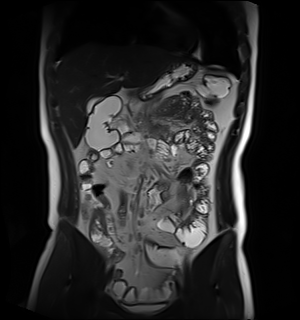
Bowel MRI (enterography), T2-weighted, coronal plane.
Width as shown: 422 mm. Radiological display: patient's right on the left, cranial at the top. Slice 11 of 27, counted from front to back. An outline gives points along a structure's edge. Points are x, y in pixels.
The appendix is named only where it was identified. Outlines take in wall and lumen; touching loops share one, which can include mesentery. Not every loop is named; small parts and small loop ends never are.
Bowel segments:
- Stomach: outline 186,58 193,59 197,62 197,71 191,78 165,89 147,101 141,101 135,97 129,97 127,93 128,90 136,90 140,87 152,83 162,73 169,69 172,62
- Small intestine: outline 184,90 191,92 199,99 204,109 210,110 213,113 214,121 218,127 214,142 215,148 212,153 212,158 208,162 209,171 204,178 205,182 209,186 208,197 210,201 210,210 207,219 207,235 202,245 193,249 186,249 182,248 176,242 170,233 156,227 155,222 159,218 171,212 174,212 176,214 181,212 181,209 177,203 177,192 180,183 176,177 181,170 190,167 196,157 194,154 189,153 183,145 181,145 175,155 173,156 170,154 166,157 163,157 159,153 152,150 145,141 143,141 138,151 125,151 119,155 115,155 111,167 108,167 105,159 101,157 93,163 94,170 91,174 92,183 106,184 103,193 110,203 110,208 104,209 103,212 107,224 112,224 114,227 114,232 111,233 110,236 114,244 124,252 124,256 121,260 115,263 107,256 106,252 94,243 89,237 89,224 92,212 94,208 100,206 101,203 92,194 90,199 86,199 86,193 80,189 78,163 80,160 86,157 89,150 92,149 98,152 104,149 108,149 118,143 127,133 138,130 137,127 138,121 149,121 152,123 168,125 169,129 173,132 189,129 191,123 186,124 178,120 156,114 156,109 165,98 176,95, minus the area inside outline 193,176 193,190 195,193 195,195 197,196 196,199 195,199 192,203 192,204 194,205 195,206 192,210 190,215 188,217 183,219 180,222 181,226 180,226 180,220 181,219 181,218 179,216 188,210 189,205 190,204 190,202 189,201 188,198 192,197 192,196 190,193 190,190 189,189 187,191 185,190 185,188 188,184 188,183 186,181 185,181 185,180 187,180 190,178 192,178; outline 116,269 122,270 121,279 125,280 129,286 137,288 158,287 168,275 171,275 174,280 172,292 164,301 155,303 126,304 122,300 117,298 112,291 112,285 114,280 117,278 115,276; outline 122,191 127,194 127,211 124,218 120,218 117,213 118,207 120,204 120,193
- Transverse colon: outline 110,95 119,96 122,101 121,111 113,119 110,127 115,128 118,121 122,119 129,124 130,130 110,147 97,151 89,147 84,140 86,121 95,103 101,101; outline 205,73 226,75 232,82 231,91 226,96 219,99 217,97 204,99 194,89 196,85 202,81
- Descending colon: outline 212,98 217,98 218,102 213,105 208,105 205,103 205,100
- Sigmoid colon: outline 145,239 151,240 166,248 177,246 182,257 181,263 178,267 159,268 151,266 144,255 143,243; outline 159,179 167,180 170,183 171,187 170,189 164,190 161,193 160,198 162,203 156,210 151,211 148,210 145,205 147,192 152,184